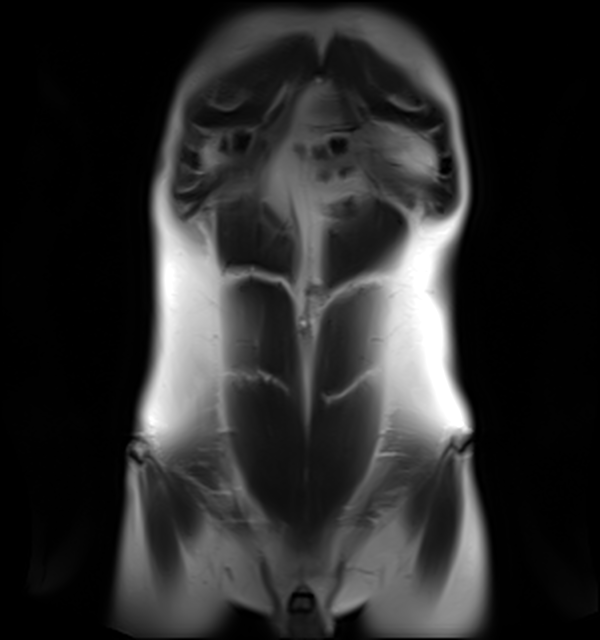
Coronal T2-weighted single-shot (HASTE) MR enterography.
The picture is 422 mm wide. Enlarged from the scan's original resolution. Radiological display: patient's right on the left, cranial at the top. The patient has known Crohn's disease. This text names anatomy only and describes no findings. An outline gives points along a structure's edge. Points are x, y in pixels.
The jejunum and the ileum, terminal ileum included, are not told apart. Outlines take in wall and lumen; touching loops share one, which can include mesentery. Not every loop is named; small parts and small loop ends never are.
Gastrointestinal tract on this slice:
- Transverse colon: outline (332, 138) (345, 138) (347, 140) (349, 147) (345, 155) (339, 159) (312, 159) (310, 157) (312, 146) (320, 144) (325, 146)